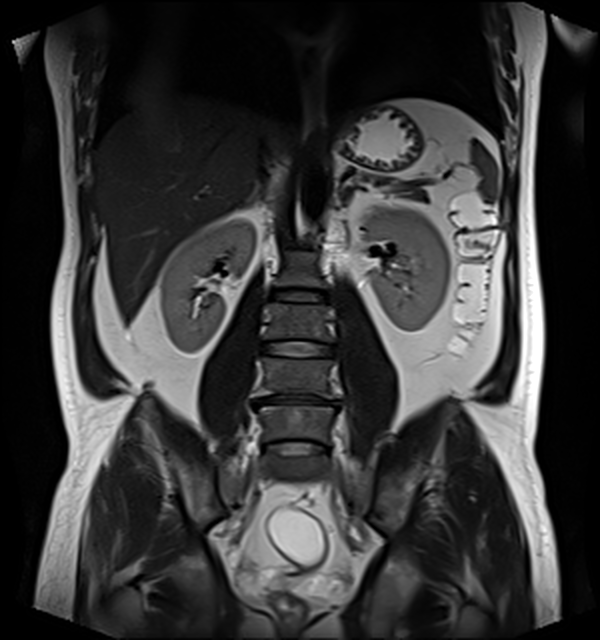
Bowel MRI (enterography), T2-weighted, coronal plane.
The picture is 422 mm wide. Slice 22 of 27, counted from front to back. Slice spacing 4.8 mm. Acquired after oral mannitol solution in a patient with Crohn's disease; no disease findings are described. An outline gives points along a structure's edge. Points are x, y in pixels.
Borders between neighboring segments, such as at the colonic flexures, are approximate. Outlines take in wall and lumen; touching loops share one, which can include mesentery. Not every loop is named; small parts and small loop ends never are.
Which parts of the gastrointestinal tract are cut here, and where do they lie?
The slice passes through the stomach to the left of the midline, the descending colon to the left of the midline and the rectum.
Stomach: outline (378, 106) (403, 110) (417, 124) (423, 136) (425, 145) (421, 157) (401, 171) (368, 169) (338, 153) (338, 140) (344, 130) (358, 116).
Descending colon: outline (468, 190) (477, 190) (488, 202) (495, 202) (501, 237) (491, 264) (485, 323) (475, 336) (469, 353) (458, 359) (446, 347) (458, 329) (452, 319) (452, 304) (458, 287) (456, 266) (460, 261) (454, 245) (456, 228) (448, 219) (448, 202) (452, 196).
Rectum, 2 separate parts: outline (282, 502) (297, 502) (325, 524) (329, 555) (321, 567) (300, 573) (268, 541) (264, 531) (266, 514); outline (276, 588) (305, 600) (307, 619) (303, 627) (294, 629) (286, 625) (280, 619) (280, 614) (270, 607) (268, 596).